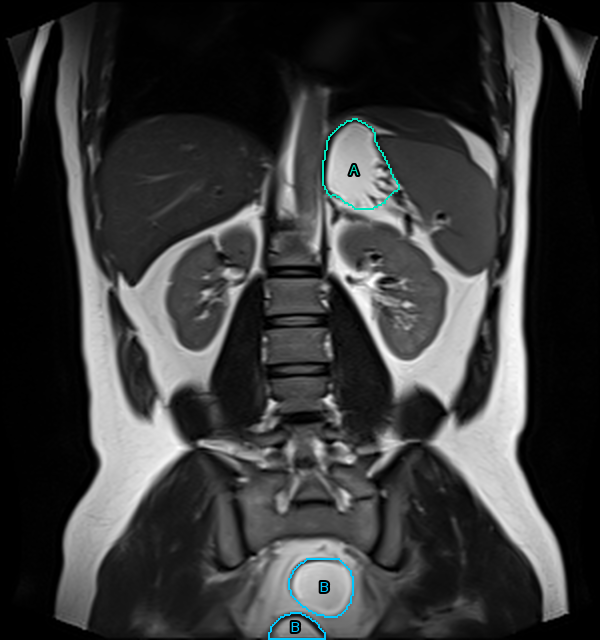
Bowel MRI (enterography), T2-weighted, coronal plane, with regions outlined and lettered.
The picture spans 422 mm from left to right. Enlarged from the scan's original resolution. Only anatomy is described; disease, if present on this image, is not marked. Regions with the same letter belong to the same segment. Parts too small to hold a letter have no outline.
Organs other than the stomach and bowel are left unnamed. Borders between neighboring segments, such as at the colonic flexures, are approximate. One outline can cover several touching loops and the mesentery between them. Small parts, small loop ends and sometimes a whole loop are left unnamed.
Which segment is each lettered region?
A: stomach
B: rectum